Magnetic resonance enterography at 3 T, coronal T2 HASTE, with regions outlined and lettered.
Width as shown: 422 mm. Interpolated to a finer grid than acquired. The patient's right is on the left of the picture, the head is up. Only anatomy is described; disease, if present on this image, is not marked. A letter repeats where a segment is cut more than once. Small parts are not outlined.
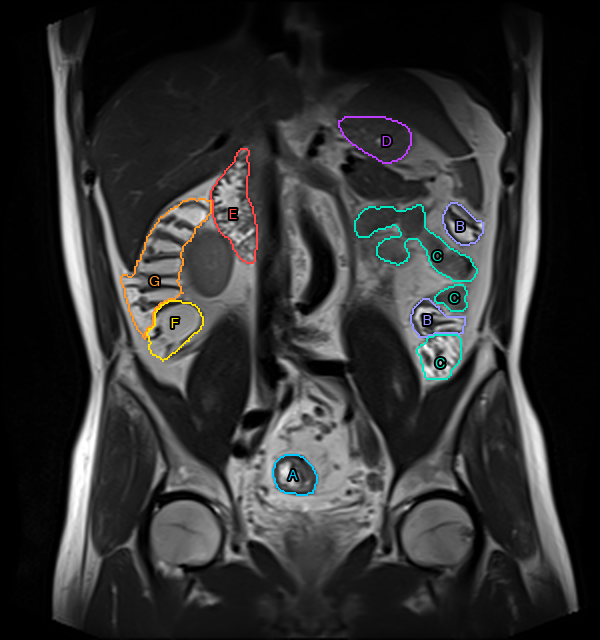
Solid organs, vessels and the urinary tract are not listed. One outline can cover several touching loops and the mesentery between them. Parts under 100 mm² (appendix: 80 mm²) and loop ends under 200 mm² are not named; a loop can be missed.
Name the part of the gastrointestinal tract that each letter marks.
A: sigmoid colon
B: descending colon
C: small intestine (jejunum and ileum)
D: stomach
E: duodenum
F: cecum
G: ascending colon